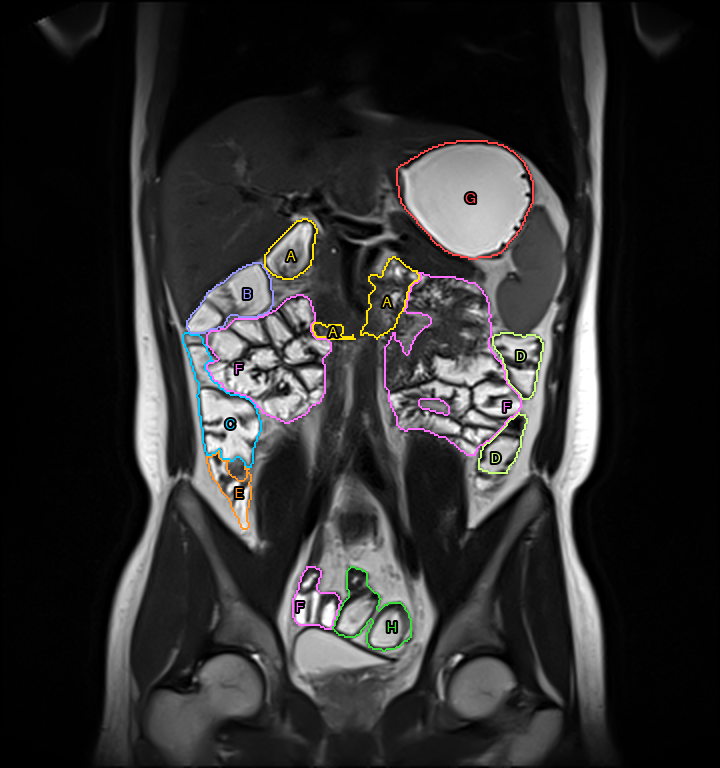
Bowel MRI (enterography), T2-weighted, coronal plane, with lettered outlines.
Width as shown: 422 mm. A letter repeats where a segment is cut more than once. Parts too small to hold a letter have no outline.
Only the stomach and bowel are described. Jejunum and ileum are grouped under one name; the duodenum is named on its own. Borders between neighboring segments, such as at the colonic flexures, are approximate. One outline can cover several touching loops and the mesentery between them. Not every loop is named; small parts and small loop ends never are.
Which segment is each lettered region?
A: duodenum
B: transverse colon
C: ascending colon
D: descending colon
E: cecum
F: jejunum/ileum
G: stomach
H: sigmoid colon